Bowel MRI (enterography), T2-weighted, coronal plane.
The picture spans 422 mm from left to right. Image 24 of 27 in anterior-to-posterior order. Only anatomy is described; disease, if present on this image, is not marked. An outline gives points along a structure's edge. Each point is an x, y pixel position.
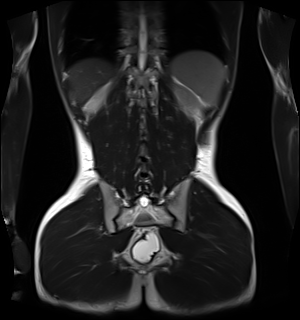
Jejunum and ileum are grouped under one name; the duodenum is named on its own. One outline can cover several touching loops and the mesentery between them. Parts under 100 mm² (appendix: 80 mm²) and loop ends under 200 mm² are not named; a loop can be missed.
This slice shows the rectum.
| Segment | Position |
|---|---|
| rectum | outline 147,231 152,231 158,236 161,249 154,256 151,262 147,264 140,264 131,258 130,248 133,243 |